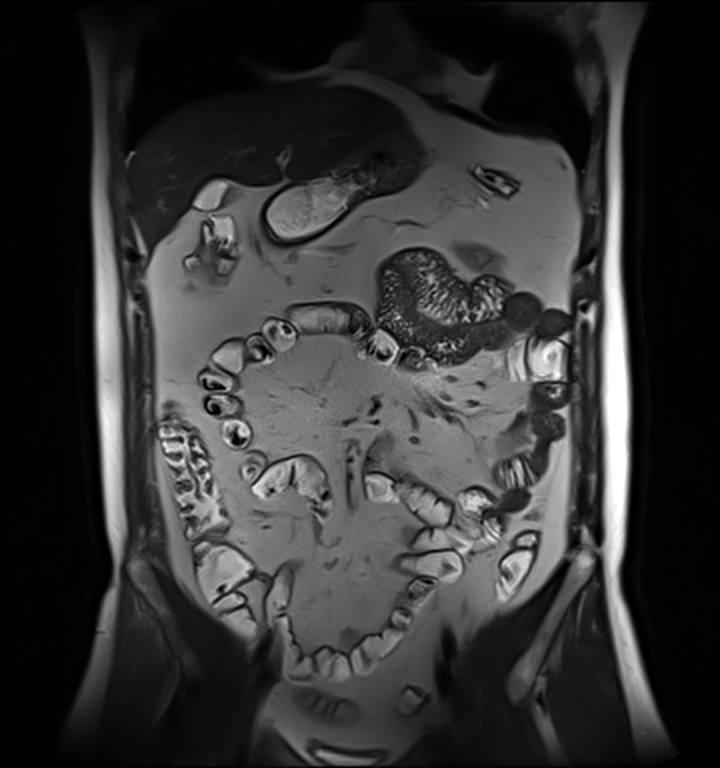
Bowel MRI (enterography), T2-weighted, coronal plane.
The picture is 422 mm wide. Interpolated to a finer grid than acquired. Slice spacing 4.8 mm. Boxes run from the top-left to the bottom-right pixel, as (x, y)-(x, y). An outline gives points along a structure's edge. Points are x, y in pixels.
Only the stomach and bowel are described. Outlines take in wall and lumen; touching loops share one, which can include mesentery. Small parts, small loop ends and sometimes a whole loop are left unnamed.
This slice shows the stomach on both sides of the midline, the small intestine on both sides of the midline, the cecum to the right of the midline, the ascending colon to the right of the midline, the transverse colon on both sides of the midline, the descending colon to the left of the midline and the sigmoid colon on both sides of the midline.
{"stomach": "outline (412, 138) (423, 144) (429, 161) (409, 187) (360, 203) (335, 227) (309, 243) (280, 249) (266, 241) (258, 221) (260, 206) (280, 186) (307, 180) (346, 160) (355, 160) (376, 144) (401, 146)", "small intestine": "outline (462, 244) (481, 244) (499, 254) (503, 260) (500, 276) (516, 290) (533, 292) (544, 306) (563, 310) (569, 316) (571, 401) (565, 410) (565, 435) (551, 444) (547, 471) (529, 490) (529, 503) (521, 511) (509, 514) (503, 537) (493, 547) (468, 555) (465, 571) (455, 583) (435, 588) (415, 612) (401, 643) (373, 673) (352, 677) (345, 683) (290, 681) (280, 671) (278, 646) (264, 621) (262, 598) (266, 586) (257, 579) (250, 581) (256, 572) (273, 574) (280, 564) (297, 562) (287, 615) (295, 639) (306, 654) (320, 646) (347, 650) (354, 640) (377, 632) (410, 581) (409, 575) (394, 567) (394, 560) (408, 551) (406, 540) (420, 522) (401, 503) (372, 503) (364, 497) (362, 464) (370, 444) (378, 438) (387, 438) (389, 442) (379, 462) (380, 470) (394, 476) (409, 472) (442, 496) (453, 498) (472, 484) (481, 484) (499, 496) (502, 490) (492, 481) (492, 466) (516, 451) (506, 447) (500, 436) (514, 416) (526, 409) (530, 386) (506, 377) (504, 352) (499, 349) (482, 349) (465, 363) (439, 371) (408, 373) (371, 359) (358, 359) (356, 344) (345, 335) (333, 333) (300, 335) (297, 343) (273, 363) (246, 367) (241, 374) (239, 397) (243, 400) (243, 417) (253, 428) (249, 447) (261, 450) (268, 460) (309, 454) (327, 474) (333, 507) (323, 525) (316, 527) (310, 502) (293, 489) (263, 501) (250, 493) (238, 471) (246, 452) (232, 449) (222, 441) (220, 422) (202, 409) (204, 390) (196, 383) (196, 374) (222, 340) (247, 336) (266, 318) (283, 316) (288, 306) (298, 302) (353, 302) (373, 320) (378, 297) (376, 270) (388, 256) (408, 246) (437, 250) (455, 275) (469, 282) (478, 272) (458, 257) (456, 248); outline (242, 584) (239, 589) (247, 596) (251, 611) (259, 622) (259, 633) (253, 639) (234, 633) (210, 607)", "cecum": "outline (186, 522) (245, 552) (257, 566) (255, 575) (208, 605) (194, 583) (190, 542) (184, 537)", "ascending colon": "outline (168, 400) (181, 406) (185, 419) (199, 430) (211, 456) (211, 477) (231, 520) (225, 533) (206, 533) (178, 515) (172, 472) (156, 437) (156, 422); outline (212, 258) (227, 281) (215, 289) (188, 291) (192, 272) (202, 260)", "transverse colon": "box (182, 214)-(239, 277); outline (476, 164) (513, 176) (521, 184) (519, 191) (509, 199) (492, 197) (489, 207) (480, 207) (474, 201) (480, 186) (468, 173) (468, 168)", "descending colon": "outline (526, 528) (537, 528) (541, 532) (537, 559) (517, 595) (507, 603) (498, 603) (494, 597) (498, 562) (510, 549) (514, 536)", "sigmoid colon": "box (292, 686)-(357, 725); box (398, 686)-(429, 715)"}